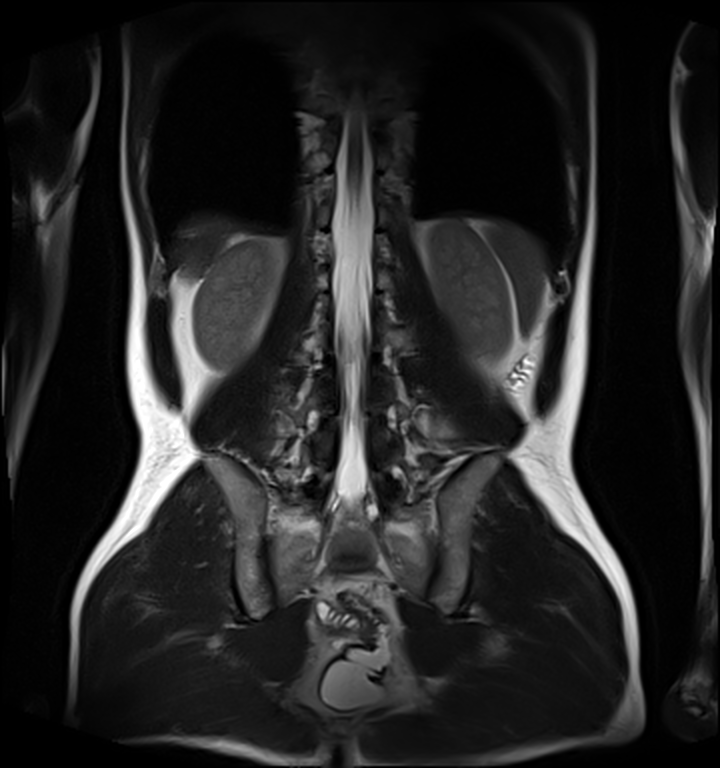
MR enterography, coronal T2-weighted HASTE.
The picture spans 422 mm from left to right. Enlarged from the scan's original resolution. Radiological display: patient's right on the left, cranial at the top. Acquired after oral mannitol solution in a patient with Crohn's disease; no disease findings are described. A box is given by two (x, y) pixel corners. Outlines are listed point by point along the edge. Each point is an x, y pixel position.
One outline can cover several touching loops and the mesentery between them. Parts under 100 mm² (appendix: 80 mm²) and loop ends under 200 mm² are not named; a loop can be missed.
{"small intestine (jejunum and ileum)": "outline (336, 592) (349, 592) (373, 606) (357, 612) (353, 624) (355, 635) (338, 637) (324, 633) (314, 621) (314, 606) (320, 600) (327, 600) (340, 616) (348, 611) (338, 603); box (508, 354)-(537, 389)", "sigmoid colon": "box (358, 612)-(389, 637)", "rectum": "box (316, 634)-(393, 713)"}